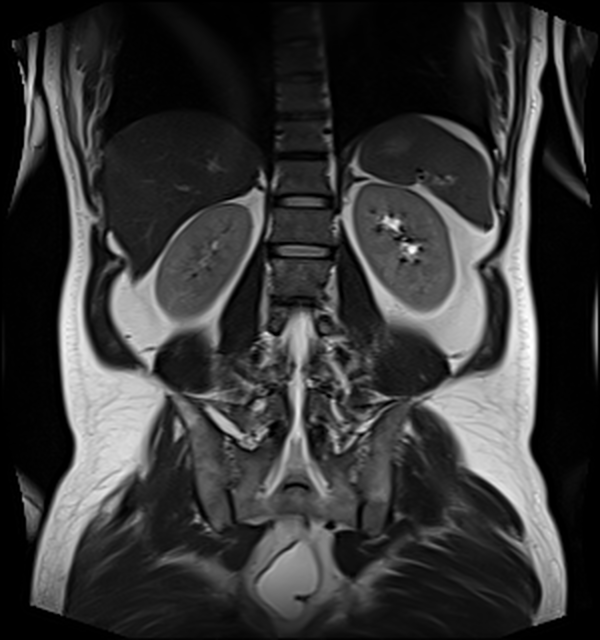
Coronal T2-weighted MRI of the abdomen and pelvis (MR enterography).
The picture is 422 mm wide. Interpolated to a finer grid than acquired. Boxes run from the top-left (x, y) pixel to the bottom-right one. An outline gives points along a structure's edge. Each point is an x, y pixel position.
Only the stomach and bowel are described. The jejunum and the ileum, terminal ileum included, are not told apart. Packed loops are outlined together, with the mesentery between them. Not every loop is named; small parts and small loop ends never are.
The slice passes through the rectum.
The rectum lies at box (254, 538) to (321, 621).